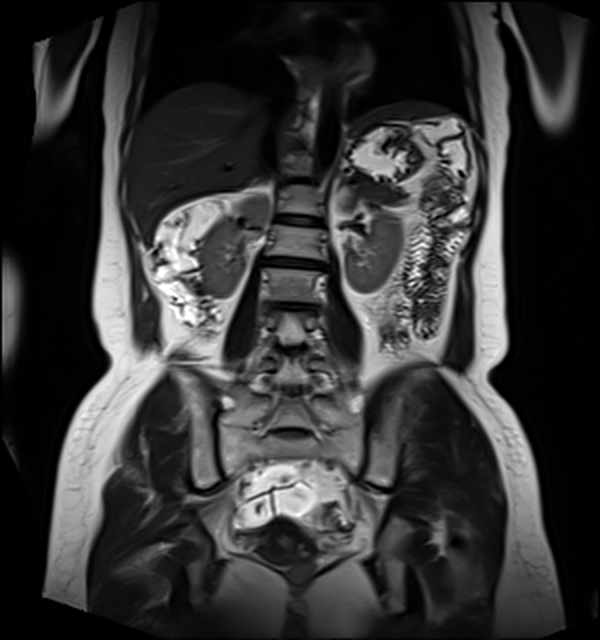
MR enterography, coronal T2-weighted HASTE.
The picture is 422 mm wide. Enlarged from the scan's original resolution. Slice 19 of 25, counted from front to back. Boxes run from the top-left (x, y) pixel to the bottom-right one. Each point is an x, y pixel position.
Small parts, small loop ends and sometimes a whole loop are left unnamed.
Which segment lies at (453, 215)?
Descending colon.
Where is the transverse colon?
Box (414, 116) to (463, 145).
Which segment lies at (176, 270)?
Ascending colon.
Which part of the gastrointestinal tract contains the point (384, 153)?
Stomach.
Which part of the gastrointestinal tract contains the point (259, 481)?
Jejunum/ileum.
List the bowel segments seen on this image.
The slice passes through the stomach on the patient's left, the jejunum/ileum on both sides of the midline, the ascending colon on the patient's right, the transverse colon on the patient's left, the descending colon on the patient's left and the sigmoid colon.